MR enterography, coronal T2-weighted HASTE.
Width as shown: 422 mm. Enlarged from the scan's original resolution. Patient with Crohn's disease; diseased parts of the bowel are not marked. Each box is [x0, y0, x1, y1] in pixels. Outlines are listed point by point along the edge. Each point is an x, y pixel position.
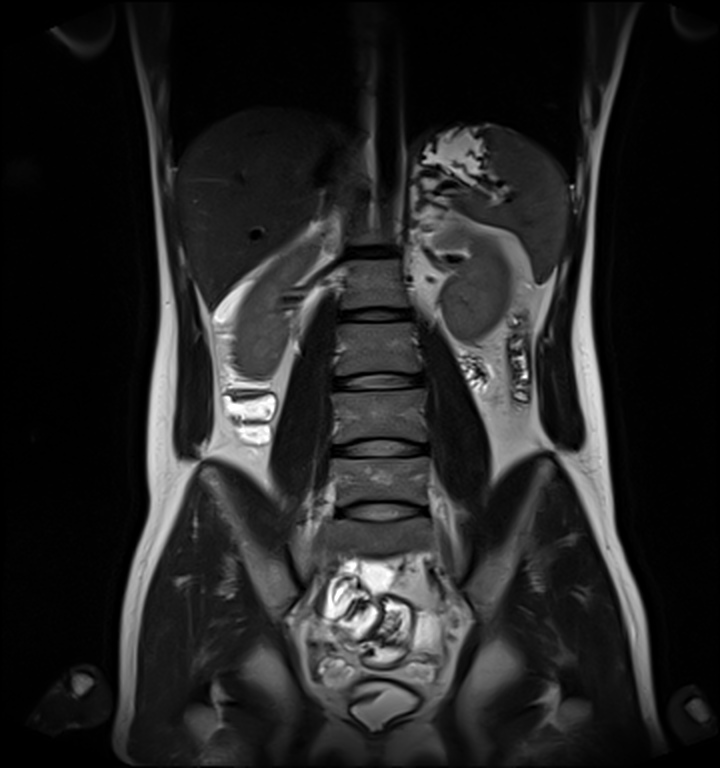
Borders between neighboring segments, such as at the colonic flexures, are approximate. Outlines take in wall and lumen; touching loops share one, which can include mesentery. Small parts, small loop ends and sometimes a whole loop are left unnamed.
{"stomach": "box [418, 124, 489, 185]", "small intestine (jejunum and ileum)": "box [322, 558, 395, 647]; box [460, 354, 493, 393]", "ascending colon": "box [212, 286, 243, 349]; box [218, 356, 277, 451]", "descending colon": "box [506, 312, 531, 407]", "sigmoid colon": "box [374, 594, 441, 651]", "rectum": "box [346, 678, 423, 733]; box [362, 636, 409, 669]"}